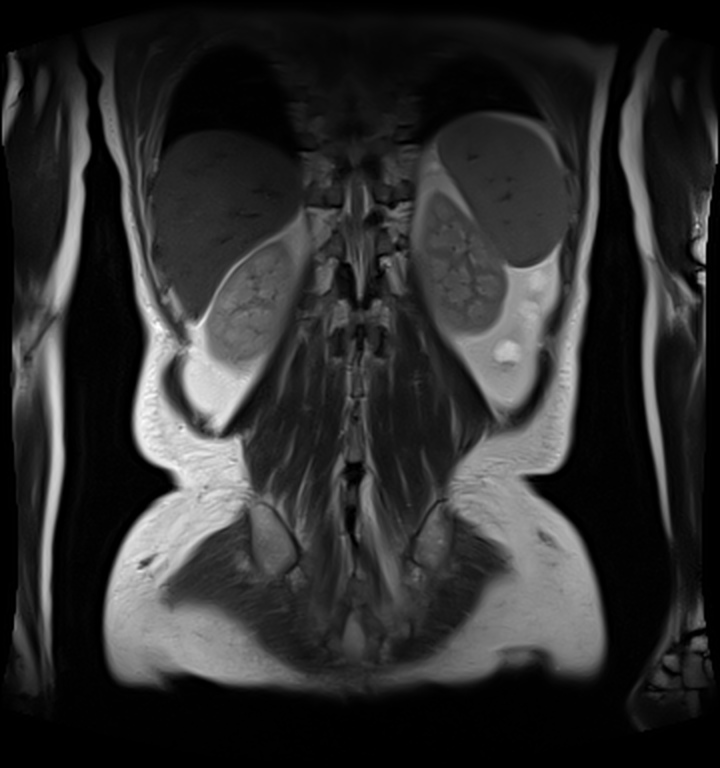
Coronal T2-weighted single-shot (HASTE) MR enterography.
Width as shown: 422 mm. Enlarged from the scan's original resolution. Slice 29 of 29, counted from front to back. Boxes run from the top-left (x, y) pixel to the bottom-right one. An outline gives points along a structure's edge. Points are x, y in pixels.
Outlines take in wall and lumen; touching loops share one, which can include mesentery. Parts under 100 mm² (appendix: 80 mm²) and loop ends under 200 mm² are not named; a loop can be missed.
Seen on this image: the descending colon on the left side.
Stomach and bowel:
- Descending colon: box (494, 338) to (521, 365); box (520, 272) to (545, 321)